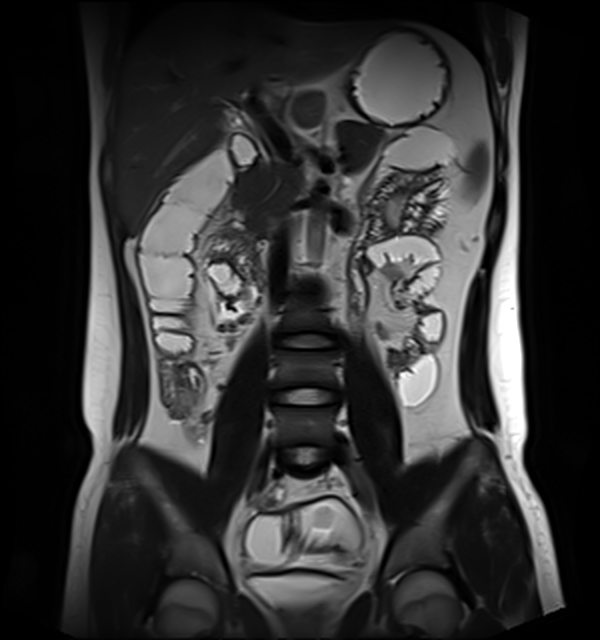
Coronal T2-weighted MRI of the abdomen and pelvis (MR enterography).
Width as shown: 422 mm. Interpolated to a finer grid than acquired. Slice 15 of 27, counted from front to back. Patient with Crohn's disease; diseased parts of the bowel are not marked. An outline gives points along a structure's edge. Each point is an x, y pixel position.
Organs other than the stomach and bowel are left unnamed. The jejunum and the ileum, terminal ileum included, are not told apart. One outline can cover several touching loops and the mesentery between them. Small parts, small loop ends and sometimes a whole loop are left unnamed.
Seen on this image: the stomach on the left side, the duodenum on the right side, the small intestine (jejunum and ileum) on both sides, the appendix on the right side, the cecum on the right side, the ascending colon on the right side, the transverse colon on the right side, the descending colon on the left side and the sigmoid colon on both sides.
{"stomach": "outline 408,24 433,34 449,58 451,93 447,103 427,121 411,127 388,127 354,113 344,97 344,84 362,48 372,36 386,28", "duodenum": "outline 230,132 241,132 249,136 261,148 257,161 245,169 238,169 228,151 226,144 230,139", "small intestine (jejunum and ileum)": "outline 208,236 233,236 253,252 261,295 257,311 237,349 233,353 226,351 211,369 203,370 207,378 207,395 198,397 180,383 174,366 186,360 195,360 198,364 205,362 208,352 224,347 212,325 212,308 218,294 204,271 202,250; outline 400,170 410,174 437,172 440,178 445,176 451,184 445,225 431,236 443,258 441,275 437,287 423,296 424,302 433,304 445,314 447,331 435,348 439,358 437,387 419,407 406,407 400,403 396,376 388,365 388,346 401,348 404,338 416,325 416,316 411,311 392,303 390,282 409,278 416,270 409,261 404,261 399,265 386,265 383,269 376,267 371,273 360,271 360,262 366,257 364,250 370,245 370,234 374,229 374,192, not counting the area inside outline 408,188 411,191 407,194 407,201 399,216 399,233 394,235 394,230 384,221 384,210 394,192 399,194", "appendix": "outline 218,384 223,384 223,389 225,390 223,401 207,421 202,421 202,416 207,414 214,407 214,402 216,401 216,388 218,387", "cecum": "outline 156,358 171,358 179,383 190,394 203,398 199,411 187,421 176,421 173,417 166,417 164,413 162,400 158,395", "ascending colon": "outline 176,176 212,186 229,186 219,211 197,236 197,243 189,252 199,277 193,305 183,313 193,322 187,331 197,336 197,343 179,361 154,349 154,338 148,327 148,310 134,265 146,214 158,190", "transverse colon": "outline 218,146 227,146 235,164 233,185 212,185 174,175 174,170 187,166 200,154 211,152", "descending colon": "outline 422,124 443,128 455,142 459,159 429,173 410,173 400,169 392,173 373,192 373,229 363,250 365,257 359,262 359,271 369,284 369,307 359,317 350,319 346,254 362,227 362,216 356,199 358,182 378,157 386,138 400,130", "sigmoid colon": "outline 326,494 339,494 351,502 363,524 365,545 353,554 353,561 331,571 292,571 271,561 250,563 238,557 242,530 250,514 256,510 283,510 290,504"}